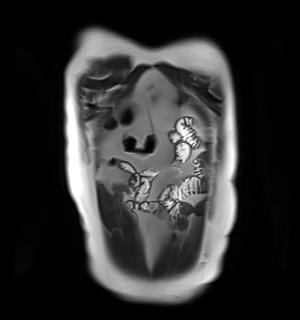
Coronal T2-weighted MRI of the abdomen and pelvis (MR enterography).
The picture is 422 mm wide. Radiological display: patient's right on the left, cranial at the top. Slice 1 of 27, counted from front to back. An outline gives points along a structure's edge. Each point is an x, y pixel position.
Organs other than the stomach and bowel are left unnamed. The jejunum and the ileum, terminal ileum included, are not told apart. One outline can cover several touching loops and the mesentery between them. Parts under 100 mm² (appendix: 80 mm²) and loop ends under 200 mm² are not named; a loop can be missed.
Seen on this image: the small bowel on both sides of the midline and the transverse colon.
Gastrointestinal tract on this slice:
- Small bowel: outline 183,116 190,116 193,118 194,122 192,127 195,130 196,134 203,143 209,144 209,147 207,149 209,159 205,165 207,190 203,193 191,194 183,200 193,207 205,198 206,204 204,214 202,216 197,216 193,211 186,217 186,220 188,222 187,228 185,230 180,230 177,226 172,229 165,219 160,219 158,216 150,212 137,211 137,223 134,225 124,216 120,203 112,199 103,198 100,195 101,186 111,195 113,192 111,187 113,183 126,184 130,177 128,172 122,170 116,165 110,165 108,163 112,158 126,161 134,167 137,172 140,172 147,168 160,171 168,167 172,164 175,154 174,145 168,138 168,132 174,128 176,120, not counting the area inside outline 202,145 205,149 198,153 192,159 193,174 186,176 178,184 168,184 161,190 156,199 148,200 150,190 152,187 152,182 158,174 160,174 167,168 174,169 180,173 182,170 179,165 188,160 192,150 196,150; outline 150,133 154,133 157,136 157,146 152,153 144,158 141,158 135,154 127,154 124,152 121,140 125,136 133,136 136,139 136,146 142,148 142,144 145,136
- Transverse colon: outline 127,106 130,106 134,113 134,119 131,124 124,126 119,123 112,130 107,130 103,127 104,119 107,115 110,115 116,119 117,114; outline 154,93 157,93 158,95 153,102 151,100 151,95